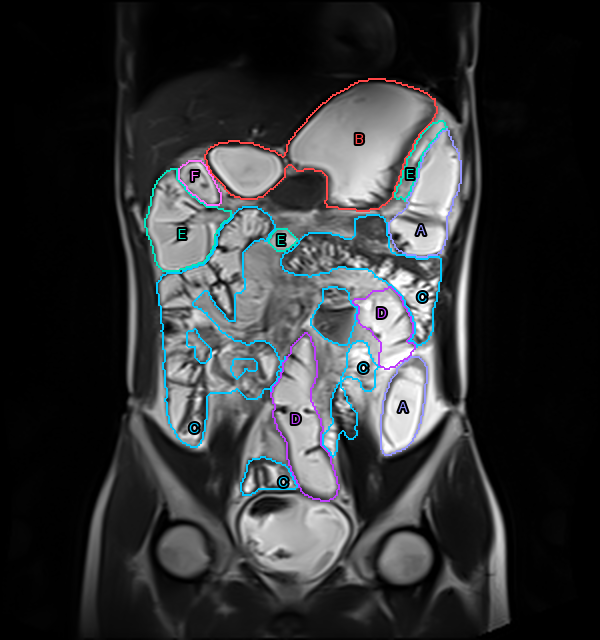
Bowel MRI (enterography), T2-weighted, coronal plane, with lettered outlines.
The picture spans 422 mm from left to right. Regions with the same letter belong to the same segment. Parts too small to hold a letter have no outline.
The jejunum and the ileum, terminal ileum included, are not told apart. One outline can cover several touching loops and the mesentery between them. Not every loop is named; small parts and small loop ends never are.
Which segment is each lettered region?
A: descending colon
B: stomach
C: small intestine (jejunum and ileum)
D: sigmoid colon
E: transverse colon
F: ascending colon